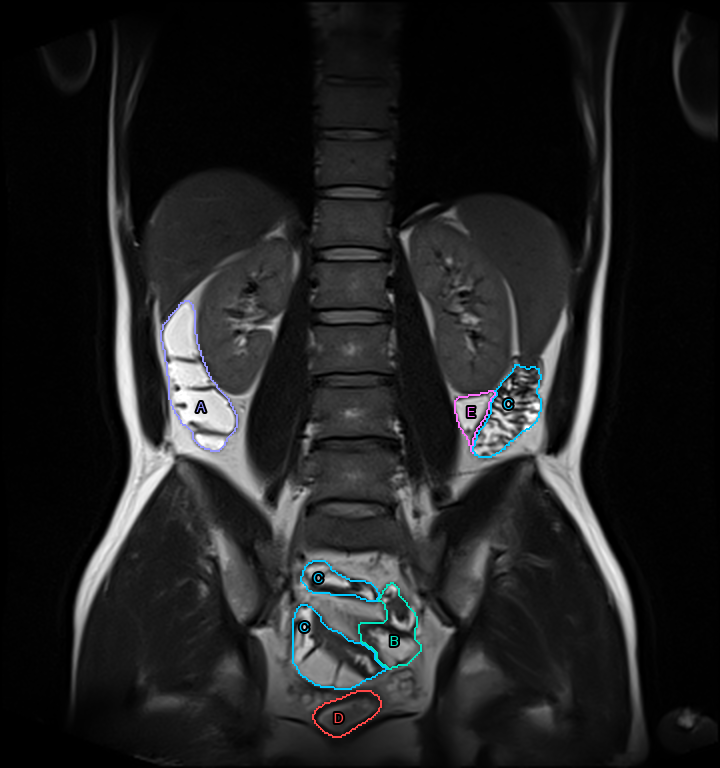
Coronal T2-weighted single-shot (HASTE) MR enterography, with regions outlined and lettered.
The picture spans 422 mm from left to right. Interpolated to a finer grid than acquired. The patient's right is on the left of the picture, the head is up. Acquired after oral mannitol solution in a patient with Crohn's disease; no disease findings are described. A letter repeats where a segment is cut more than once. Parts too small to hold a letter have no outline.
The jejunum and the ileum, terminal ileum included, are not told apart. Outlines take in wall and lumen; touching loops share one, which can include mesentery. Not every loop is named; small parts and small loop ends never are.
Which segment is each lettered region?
A: ascending colon
B: sigmoid colon
C: small bowel
D: rectum
E: descending colon